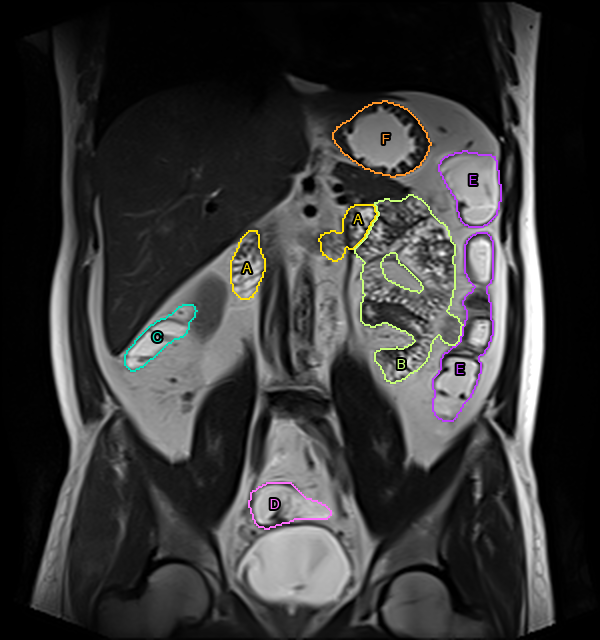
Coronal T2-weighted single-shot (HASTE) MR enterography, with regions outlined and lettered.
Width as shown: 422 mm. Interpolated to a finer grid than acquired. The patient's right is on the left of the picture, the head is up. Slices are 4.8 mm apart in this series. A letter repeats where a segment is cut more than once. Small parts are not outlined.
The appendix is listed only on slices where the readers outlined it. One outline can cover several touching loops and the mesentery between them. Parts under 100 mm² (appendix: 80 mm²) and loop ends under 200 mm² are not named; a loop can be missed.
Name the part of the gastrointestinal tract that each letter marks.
A: duodenum
B: jejunum/ileum
C: ascending colon
D: sigmoid colon
E: descending colon
F: stomach